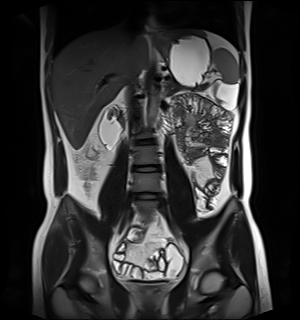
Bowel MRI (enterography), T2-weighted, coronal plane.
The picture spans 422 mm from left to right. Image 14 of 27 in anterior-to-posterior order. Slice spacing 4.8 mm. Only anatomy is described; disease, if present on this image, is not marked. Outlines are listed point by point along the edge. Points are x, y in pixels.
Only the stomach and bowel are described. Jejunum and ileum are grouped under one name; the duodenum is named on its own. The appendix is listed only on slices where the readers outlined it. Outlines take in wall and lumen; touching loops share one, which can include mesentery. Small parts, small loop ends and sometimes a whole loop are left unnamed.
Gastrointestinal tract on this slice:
- Stomach: outline 189,34 205,37 211,48 211,64 208,72 205,75 202,82 193,88 179,84 168,70 166,63 170,44 177,38
- Duodenum: outline 113,104 116,104 122,110 120,120 124,125 124,135 113,150 107,150 99,140 97,127 104,110; outline 170,102 172,105 172,120 174,124 169,131 164,133 161,136 159,136 157,135 156,132 160,126 161,116 168,110
- Small intestine (jejunum and ileum): outline 122,241 126,243 124,260 141,267 147,261 148,257 155,250 158,249 160,255 165,262 163,277 156,280 137,280 125,275 118,274 112,264 112,255 116,247; outline 182,93 198,94 205,97 223,109 229,111 233,116 232,128 226,148 227,165 224,176 219,184 219,190 216,194 207,195 202,188 208,180 214,177 209,157 204,155 196,159 191,165 186,164 182,154 178,149 176,138 173,134 174,131 171,130 175,123 173,120 173,105 170,101 172,97
- Transverse colon: outline 210,85 214,86 214,92 216,99 207,95 206,91
- Descending colon: outline 194,171 195,180 197,182 198,185 202,189 203,191 205,192 207,196 209,196 208,198 210,201 210,203 206,205 198,200 197,196 195,193 194,183 193,182 193,172; outline 217,78 221,79 224,83 237,83 239,86 237,103 235,108 232,110 227,110 223,108 219,105 217,101 215,86 211,84 213,82 211,81
- Sigmoid colon: outline 135,225 145,228 144,239 142,242 132,242 126,238 128,230; outline 164,238 172,239 184,257 183,267 175,278 167,278 164,276 166,262 159,250 160,248 164,246 161,242; outline 212,195 214,195 214,197 216,199 212,212 204,217 197,216 197,210 195,207 196,200 206,206 211,203 209,197
- Rectum: outline 147,297 150,298 154,303 154,309 151,312 145,310 144,308 144,300